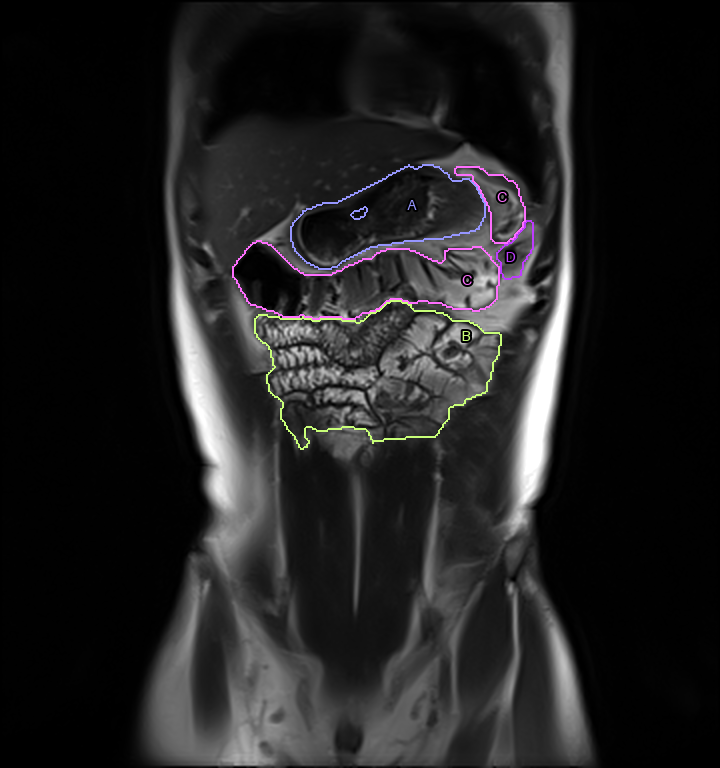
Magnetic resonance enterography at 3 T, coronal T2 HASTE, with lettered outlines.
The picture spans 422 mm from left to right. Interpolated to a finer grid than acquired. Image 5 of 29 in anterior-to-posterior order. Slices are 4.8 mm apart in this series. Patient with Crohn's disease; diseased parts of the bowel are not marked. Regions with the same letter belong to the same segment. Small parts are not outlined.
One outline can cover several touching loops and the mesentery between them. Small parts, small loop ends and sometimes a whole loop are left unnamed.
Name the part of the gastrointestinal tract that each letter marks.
A: stomach
B: small bowel
C: transverse colon
D: descending colon